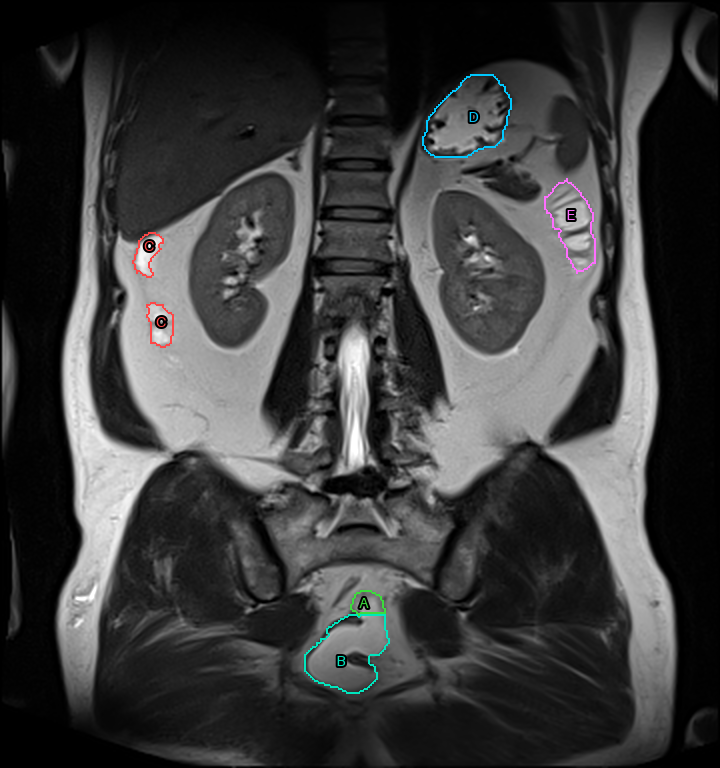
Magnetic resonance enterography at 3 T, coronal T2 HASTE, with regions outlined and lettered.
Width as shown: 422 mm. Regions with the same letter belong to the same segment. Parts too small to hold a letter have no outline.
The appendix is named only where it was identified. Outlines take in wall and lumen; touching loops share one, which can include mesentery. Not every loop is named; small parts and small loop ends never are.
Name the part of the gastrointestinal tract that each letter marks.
A: sigmoid colon
B: rectum
C: ascending colon
D: stomach
E: descending colon